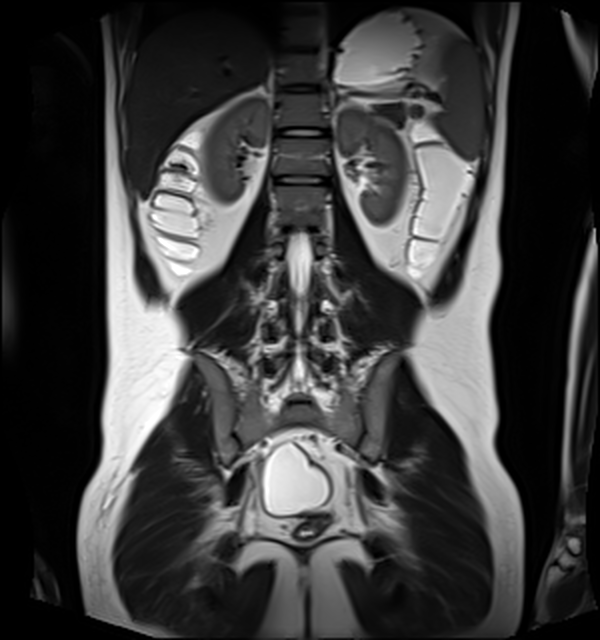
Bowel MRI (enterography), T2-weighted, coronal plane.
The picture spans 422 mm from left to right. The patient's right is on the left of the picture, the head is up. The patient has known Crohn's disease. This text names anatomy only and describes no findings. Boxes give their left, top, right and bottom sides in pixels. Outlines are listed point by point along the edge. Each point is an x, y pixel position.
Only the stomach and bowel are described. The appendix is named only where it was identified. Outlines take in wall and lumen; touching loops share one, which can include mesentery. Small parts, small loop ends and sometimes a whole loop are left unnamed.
This slice shows the stomach on the left side, the ascending colon on the right side, the descending colon on the left side, the sigmoid colon and the rectum.
{"stomach": "box left=330, top=8, right=425, bottom=87", "ascending colon": "box left=146, top=130, right=201, bottom=275", "descending colon": "box left=406, top=120, right=473, bottom=279", "sigmoid colon": "outline (296, 434) (315, 436) (319, 440) (323, 457) (320, 459) (302, 449) (292, 439)", "rectum": "box left=258, top=440, right=333, bottom=541"}